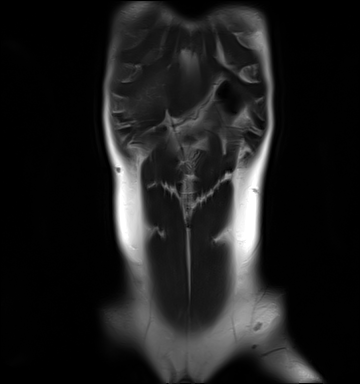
MR enterography, coronal T2-weighted HASTE: 6 images, anterior to posterior.
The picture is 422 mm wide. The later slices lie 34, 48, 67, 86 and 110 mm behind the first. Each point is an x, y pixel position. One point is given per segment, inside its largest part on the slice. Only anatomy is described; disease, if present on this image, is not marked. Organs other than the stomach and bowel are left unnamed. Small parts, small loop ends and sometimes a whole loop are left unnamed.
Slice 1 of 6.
Transverse colon (230, 101).
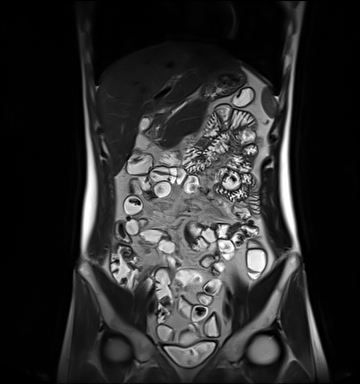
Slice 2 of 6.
Stomach (224, 84), duodenum (154, 131), small intestine (221, 244), cecum (123, 272), ascending colon (139, 163), transverse colon (246, 96), sigmoid colon (256, 258).
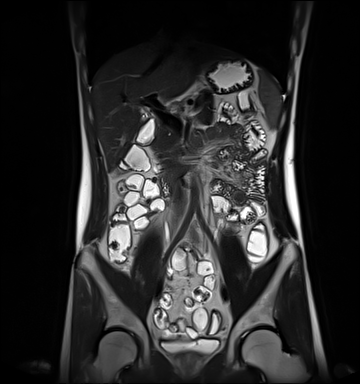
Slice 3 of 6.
Stomach (226, 76), duodenum (146, 133), small intestine (244, 213), cecum (116, 255), ascending colon (119, 234), transverse colon (239, 97), descending colon (258, 236), sigmoid colon (256, 255).
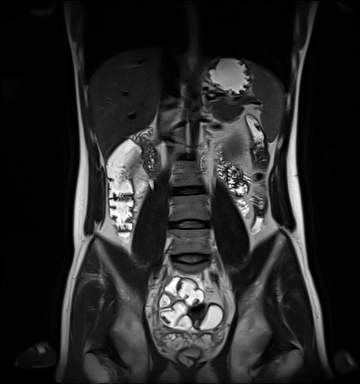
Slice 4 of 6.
Stomach (230, 75), duodenum (144, 139), small intestine (172, 285), ascending colon (121, 201), descending colon (260, 155), sigmoid colon (204, 317), rectum (188, 357).
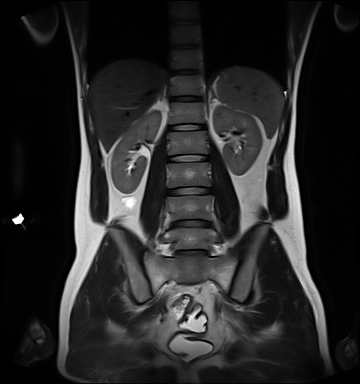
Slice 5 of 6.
Small intestine (179, 312), sigmoid colon (198, 306), rectum (188, 343).
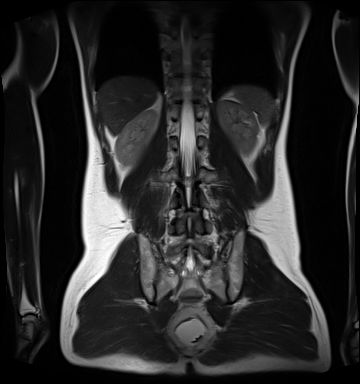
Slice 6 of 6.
Rectum (189, 332).
In order along the tract: stomach on slices 2, 3 and 4; duodenum on slices 2, 3 and 4; small intestine on slices 2, 3, 4 and 5; cecum on slices 2 and 3; ascending colon on slices 2, 3 and 4; transverse colon on slices 1, 2 and 3; descending colon on slices 3 and 4; sigmoid colon on slices 2, 3, 4 and 5; rectum on slices 4, 5 and 6.